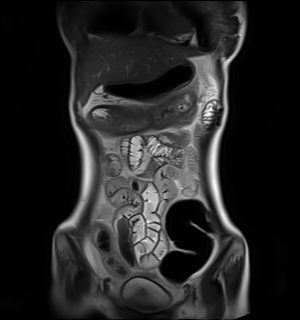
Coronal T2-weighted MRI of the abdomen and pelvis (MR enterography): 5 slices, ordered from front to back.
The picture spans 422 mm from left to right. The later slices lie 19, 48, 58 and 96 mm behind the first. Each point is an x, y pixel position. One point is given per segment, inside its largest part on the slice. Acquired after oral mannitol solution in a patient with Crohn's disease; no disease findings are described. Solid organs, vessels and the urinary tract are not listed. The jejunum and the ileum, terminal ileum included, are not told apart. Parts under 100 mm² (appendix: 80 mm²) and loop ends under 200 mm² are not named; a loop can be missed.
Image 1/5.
Stomach (178, 77), small intestine (jejunum and ileum) (154, 202), cecum (100, 236), transverse colon (117, 120), sigmoid colon (177, 266).
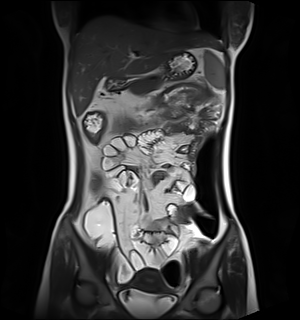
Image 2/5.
Stomach (182, 65), small intestine (jejunum and ileum) (191, 197), ascending colon (96, 182), transverse colon (191, 96), descending colon (204, 180), sigmoid colon (208, 225).
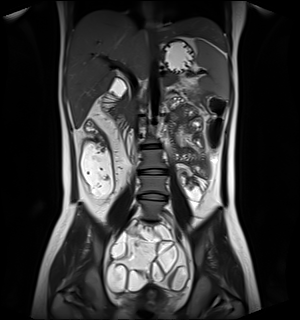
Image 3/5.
Stomach (177, 55), duodenum (118, 88), small intestine (jejunum and ileum) (190, 194), ascending colon (96, 164), transverse colon (90, 126), descending colon (216, 106), sigmoid colon (180, 276).
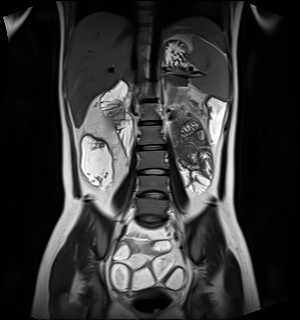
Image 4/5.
Stomach (175, 53), duodenum (111, 103), small intestine (jejunum and ileum) (125, 249), ascending colon (96, 161), descending colon (217, 108), sigmoid colon (176, 280), rectum (159, 300).
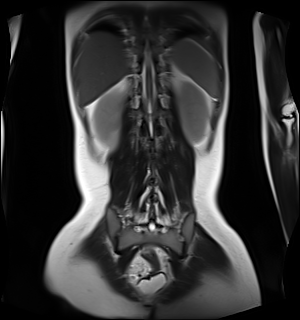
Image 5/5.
Rectum (149, 285).
Course from stomach to rectum: stomach (images 1, 2, 3 and 4); duodenum (images 3 and 4); small intestine (jejunum and ileum) (images 1, 2, 3 and 4); cecum (image 1); ascending colon (images 2, 3 and 4); transverse colon (images 1, 2 and 3); descending colon (images 2, 3 and 4); sigmoid colon (images 1, 2, 3 and 4); rectum (images 4 and 5).